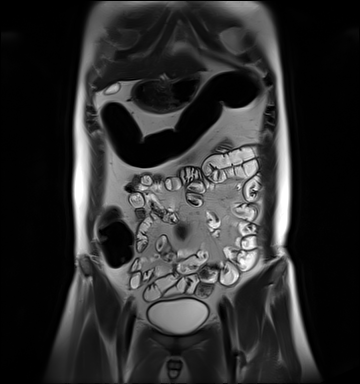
Magnetic resonance enterography at 3 T, coronal T2 HASTE.
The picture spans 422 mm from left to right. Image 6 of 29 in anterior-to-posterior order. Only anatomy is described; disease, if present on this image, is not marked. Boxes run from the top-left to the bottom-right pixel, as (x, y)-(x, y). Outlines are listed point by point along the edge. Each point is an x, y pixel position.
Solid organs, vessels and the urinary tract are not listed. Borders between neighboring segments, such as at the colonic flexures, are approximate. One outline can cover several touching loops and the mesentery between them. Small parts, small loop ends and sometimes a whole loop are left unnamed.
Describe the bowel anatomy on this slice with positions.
The stomach is seen at box (131, 75)-(200, 113).
The small intestine (jejunum and ileum) appears in 2 parts: outline (225, 139) (230, 140) (235, 148) (244, 144) (257, 144) (259, 147) (258, 162) (261, 188) (258, 191) (256, 201) (258, 213) (253, 221) (258, 227) (256, 234) (259, 250) (258, 260) (251, 269) (240, 274) (238, 281) (234, 285) (225, 286) (216, 282) (212, 291) (206, 297) (182, 293) (169, 297) (161, 297) (150, 302) (145, 301) (142, 296) (143, 291) (154, 278) (135, 289) (130, 289) (128, 286) (130, 277) (128, 271) (135, 258) (149, 258) (156, 253) (155, 241) (161, 234) (167, 236) (174, 251) (188, 249) (192, 252) (196, 252) (201, 248) (205, 249) (208, 252) (206, 261) (208, 264) (225, 259) (222, 251) (223, 247) (235, 247) (235, 239) (240, 236) (237, 227) (240, 219) (233, 212) (232, 205) (246, 201) (241, 190) (236, 186) (238, 183) (243, 183) (245, 179) (231, 177) (222, 183) (218, 183) (212, 190) (207, 190) (203, 194) (201, 206) (194, 206) (186, 201) (183, 186) (176, 190) (167, 190) (163, 187) (154, 190) (159, 202) (165, 208) (175, 211) (178, 220) (174, 223) (167, 223) (157, 219) (147, 231) (148, 242) (141, 252) (136, 250) (135, 234) (139, 222) (134, 213) (134, 208) (128, 201) (128, 193) (125, 191) (124, 186) (132, 179) (134, 175) (147, 172) (152, 174) (159, 173) (164, 177) (168, 177) (175, 175) (177, 170) (183, 166) (199, 167) (203, 160) (212, 152) (214, 147), not counting the area inside outline (159, 260) (164, 262) (165, 263) (164, 264) (156, 264) (151, 267) (144, 269) (144, 265) (146, 263) (148, 262) (153, 263); box (205, 210)-(220, 238).
Cecum: box (98, 220)-(134, 268).
Ascending colon: outline (111, 206) (117, 207) (122, 213) (122, 217) (113, 221) (99, 235) (97, 233) (98, 224) (104, 212).
Transverse colon: outline (238, 69) (247, 69) (257, 76) (262, 87) (261, 94) (244, 107) (229, 108) (224, 106) (217, 121) (184, 153) (160, 165) (147, 168) (128, 165) (115, 154) (99, 115) (100, 108) (105, 102) (116, 101) (121, 103) (136, 121) (142, 135) (145, 136) (163, 129) (173, 128) (181, 112) (197, 96) (211, 77) (221, 72).
The sigmoid colon is seen at box (175, 224)-(188, 240).